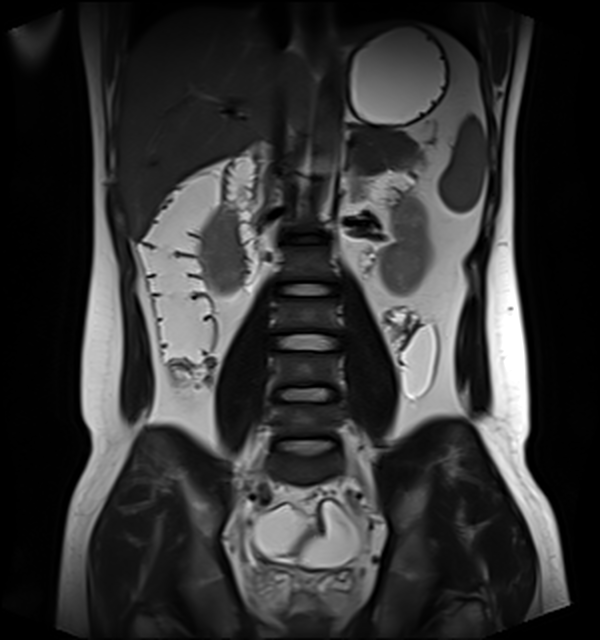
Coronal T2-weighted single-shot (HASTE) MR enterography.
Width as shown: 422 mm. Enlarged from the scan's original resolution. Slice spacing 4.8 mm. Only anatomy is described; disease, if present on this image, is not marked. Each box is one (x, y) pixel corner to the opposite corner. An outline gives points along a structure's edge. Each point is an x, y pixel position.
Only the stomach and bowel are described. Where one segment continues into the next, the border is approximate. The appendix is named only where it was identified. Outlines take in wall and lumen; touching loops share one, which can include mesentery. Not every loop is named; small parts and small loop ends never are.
The slice passes through the stomach on the patient's left, the duodenum on the patient's right, the jejunum/ileum on the patient's left, the appendix on the patient's right, the cecum on the patient's right, the ascending colon on the patient's right, the transverse colon on the patient's right, the descending colon on the patient's left, the sigmoid colon on both sides of the midline and the rectum.
{"stomach": "box (346, 24) to (451, 129)", "duodenum": "outline 244,148 255,152 259,158 257,199 251,206 259,240 259,263 269,264 273,268 273,273 267,279 256,277 251,285 242,277 242,250 236,235 236,206 224,201 222,197 222,178 226,166", "jejunum/ileum": "box (380, 306) to (439, 401)", "appendix": "outline 210,356 215,356 213,381 209,385 204,385 204,378 208,375 208,362 206,361 206,358 209,358", "cecum": "box (166, 362) to (207, 383)", "ascending colon": "box (138, 176) to (215, 363)", "transverse colon": "outline 226,158 229,161 223,166 219,205 216,209 194,185 188,174", "descending colon": "box (368, 168) to (415, 209)", "sigmoid colon": "outline 320,498 333,498 341,502 353,516 353,521 324,525 291,558 291,563 272,561 260,555 256,540 252,537 254,514 263,512 278,502 289,502 292,506 313,514", "rectum": "outline 344,522 355,522 361,530 363,547 357,557 343,567 325,573 306,571 292,563 292,558 305,550 318,532 326,526"}